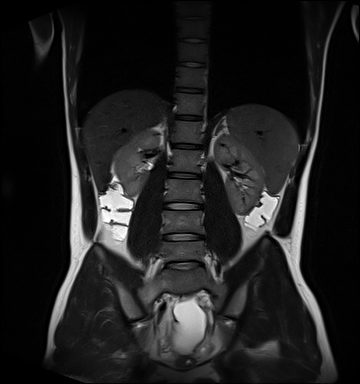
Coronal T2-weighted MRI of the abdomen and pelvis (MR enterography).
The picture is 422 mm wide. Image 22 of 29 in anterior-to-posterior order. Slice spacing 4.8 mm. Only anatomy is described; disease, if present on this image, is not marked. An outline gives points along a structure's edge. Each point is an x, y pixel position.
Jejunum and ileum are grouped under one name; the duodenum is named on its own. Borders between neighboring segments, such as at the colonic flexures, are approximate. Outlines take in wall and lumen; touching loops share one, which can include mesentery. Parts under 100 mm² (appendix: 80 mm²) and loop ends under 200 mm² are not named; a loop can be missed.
Seen on this image: the ascending colon to the right of the midline, the descending colon to the left of the midline, the sigmoid colon and the rectum.
The ascending colon is seen at outline (113, 175) (118, 178) (125, 193) (134, 201) (127, 233) (121, 241) (115, 240) (111, 232) (104, 226) (100, 216) (98, 201) (98, 196) (106, 189).
The descending colon lies at outline (263, 190) (265, 190) (270, 195) (279, 196) (277, 207) (269, 221) (256, 230) (249, 230) (243, 225) (243, 217) (253, 206) (258, 203) (259, 197).
Sigmoid colon: outline (188, 297) (195, 297) (198, 303) (206, 311) (208, 315) (207, 327) (200, 326) (195, 322) (174, 313) (172, 314) (172, 307) (174, 303) (181, 298).
The rectum is seen at outline (173, 314) (189, 320) (200, 327) (206, 328) (205, 337) (193, 355) (195, 359) (194, 365) (183, 371) (177, 369) (175, 366) (177, 356) (170, 345).